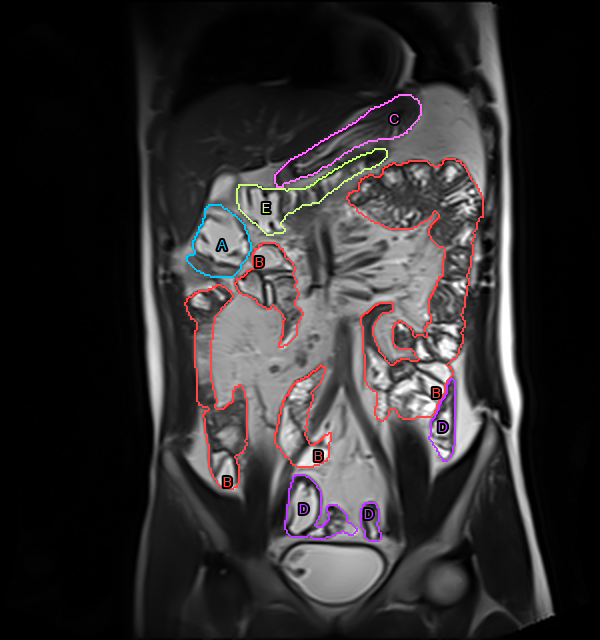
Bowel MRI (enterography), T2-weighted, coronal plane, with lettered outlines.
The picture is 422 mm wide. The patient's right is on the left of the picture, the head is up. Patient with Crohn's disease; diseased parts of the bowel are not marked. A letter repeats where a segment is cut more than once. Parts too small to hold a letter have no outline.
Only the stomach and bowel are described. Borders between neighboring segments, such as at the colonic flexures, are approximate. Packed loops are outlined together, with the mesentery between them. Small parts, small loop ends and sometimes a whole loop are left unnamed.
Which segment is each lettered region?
A: ascending colon
B: small intestine
C: stomach
D: sigmoid colon
E: transverse colon